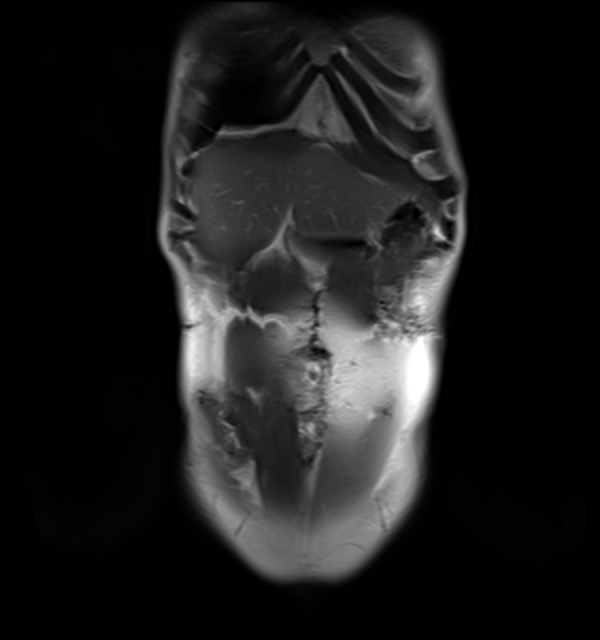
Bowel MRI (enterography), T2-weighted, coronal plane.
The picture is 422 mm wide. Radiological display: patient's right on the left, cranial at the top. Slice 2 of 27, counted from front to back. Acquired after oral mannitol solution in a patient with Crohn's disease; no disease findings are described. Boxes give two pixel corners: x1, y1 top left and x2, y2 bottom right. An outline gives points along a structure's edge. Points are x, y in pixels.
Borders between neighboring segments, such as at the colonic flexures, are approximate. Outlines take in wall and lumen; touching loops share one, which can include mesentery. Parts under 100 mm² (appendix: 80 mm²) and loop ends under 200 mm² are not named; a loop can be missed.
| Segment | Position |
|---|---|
| stomach | outline 406,198 417,198 423,204 431,220 431,229 423,249 415,257 396,261 387,269 376,269 369,259 358,259 353,253 308,253 288,233 291,228 300,234 365,234 372,242 377,242 380,224 388,212 |
| small intestine | box x1=298 y1=418 x2=321 y2=451 |